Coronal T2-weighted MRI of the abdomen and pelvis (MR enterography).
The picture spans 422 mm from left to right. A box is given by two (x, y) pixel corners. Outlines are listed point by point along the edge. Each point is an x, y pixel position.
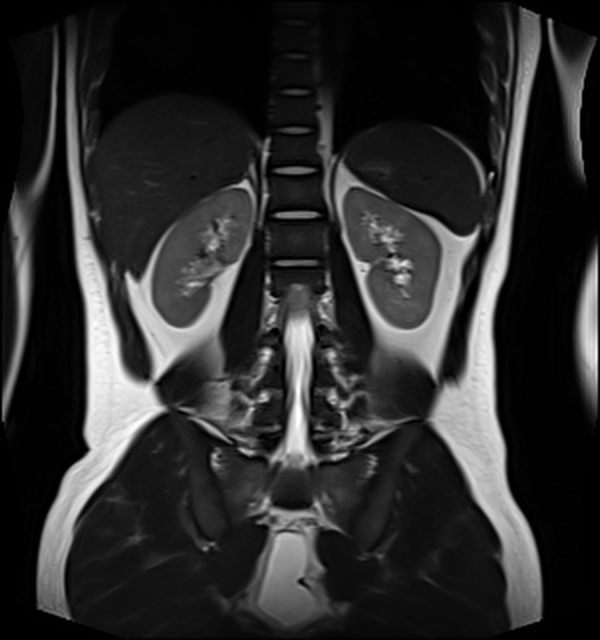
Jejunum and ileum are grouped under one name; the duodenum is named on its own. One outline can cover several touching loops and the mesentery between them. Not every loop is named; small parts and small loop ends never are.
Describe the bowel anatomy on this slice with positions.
Seen on this image: the rectum.
Rectum: box (256, 528)-(317, 629).